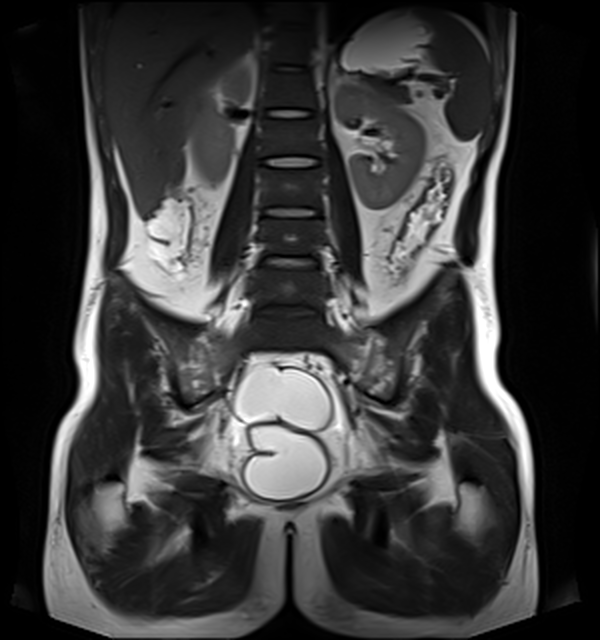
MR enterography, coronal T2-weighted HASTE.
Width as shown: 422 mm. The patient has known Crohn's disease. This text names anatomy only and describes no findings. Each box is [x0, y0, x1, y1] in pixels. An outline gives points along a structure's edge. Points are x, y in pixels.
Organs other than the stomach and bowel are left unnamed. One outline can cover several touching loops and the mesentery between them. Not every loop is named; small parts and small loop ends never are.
This slice shows the stomach on the patient's left, the small intestine on the patient's right, the ascending colon on the patient's right, the descending colon on the patient's left, the sigmoid colon and the rectum.
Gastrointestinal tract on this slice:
- Stomach: box [338, 10, 433, 75]
- Small intestine: box [224, 416, 243, 447]
- Ascending colon: box [144, 194, 195, 279]
- Descending colon: outline 438,154 447,154 455,170 455,187 445,221 429,245 421,250 405,279 396,283 388,271 386,256 406,210 420,197 432,171 432,160
- Sigmoid colon: box [232, 358, 279, 421]
- Rectum: outline 276,366 295,366 319,378 331,392 335,404 333,423 319,432 331,454 331,475 321,489 293,501 260,499 252,495 240,479 240,466 250,453 246,424 269,422 276,415 280,379